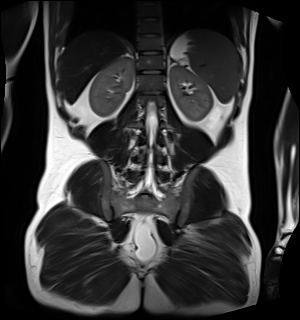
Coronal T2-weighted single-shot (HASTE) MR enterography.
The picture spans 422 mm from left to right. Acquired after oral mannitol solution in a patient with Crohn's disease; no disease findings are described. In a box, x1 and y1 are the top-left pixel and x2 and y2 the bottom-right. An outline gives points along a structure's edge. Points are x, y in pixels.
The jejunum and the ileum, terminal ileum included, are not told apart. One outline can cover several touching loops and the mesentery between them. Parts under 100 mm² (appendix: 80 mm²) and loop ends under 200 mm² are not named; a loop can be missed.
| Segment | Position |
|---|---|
| stomach | box x1=169 y1=35 x2=192 y2=66 |
| descending colon | outline 217,105 224,107 225,112 221,120 216,124 214,128 208,128 205,122 212,114 |
| rectum | box x1=133 y1=220 x2=156 y2=264 |